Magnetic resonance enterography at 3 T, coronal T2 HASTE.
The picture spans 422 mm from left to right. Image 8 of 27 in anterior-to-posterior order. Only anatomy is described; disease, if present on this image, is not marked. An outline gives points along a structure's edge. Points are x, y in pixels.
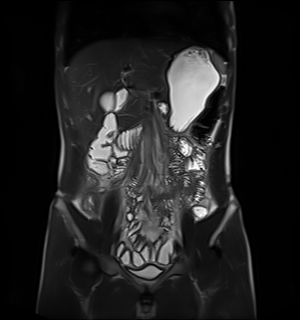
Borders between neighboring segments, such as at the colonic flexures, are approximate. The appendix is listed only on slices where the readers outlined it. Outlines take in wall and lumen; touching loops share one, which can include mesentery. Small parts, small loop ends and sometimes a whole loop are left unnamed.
The stomach is seen at outline (189, 46) (200, 46) (207, 49) (212, 62) (221, 76) (221, 79) (220, 83) (210, 96) (205, 109) (185, 131) (177, 133) (167, 125) (169, 107) (168, 85) (165, 78) (165, 71) (172, 56) (176, 52).
Duodenum, 3 separate parts: outline (120, 87) (125, 87) (130, 94) (123, 107) (118, 111) (114, 111) (114, 93); outline (138, 124) (141, 124) (142, 129) (137, 139) (134, 142) (133, 148) (130, 150) (120, 148) (115, 142) (119, 132) (125, 129) (132, 128); outline (158, 101) (163, 101) (166, 104) (166, 112) (163, 115) (159, 113) (157, 109) (156, 104).
The small intestine (jejunum and ileum) lies in 3 separate regions: outline (88, 196) (92, 197) (92, 203) (95, 206) (98, 213) (100, 215) (99, 218) (92, 215) (89, 212) (87, 208) (87, 197); outline (128, 155) (129, 156) (129, 161) (125, 170) (124, 178) (118, 179) (111, 176) (109, 166) (110, 159) (112, 157) (115, 159) (124, 158); outline (166, 127) (168, 127) (171, 131) (179, 136) (185, 136) (192, 142) (194, 141) (192, 145) (195, 148) (195, 152) (185, 160) (182, 169) (185, 172) (191, 173) (194, 170) (205, 169) (205, 193) (204, 196) (192, 206) (186, 203) (181, 203) (176, 197) (171, 214) (173, 222) (168, 232) (168, 237) (158, 247) (154, 260) (146, 262) (138, 267) (125, 265) (115, 255) (115, 248) (121, 241) (123, 241) (127, 247) (132, 248) (129, 240) (123, 232) (123, 229) (128, 222) (125, 216) (127, 212) (127, 201) (129, 198) (125, 192) (124, 185) (132, 178) (137, 179) (137, 188) (143, 195) (143, 200) (136, 205) (137, 210) (135, 217) (142, 223) (140, 231) (147, 238) (154, 239) (157, 236) (160, 217) (153, 209) (150, 196) (153, 192) (159, 193) (164, 189) (162, 180) (168, 171) (167, 166) (169, 162) (167, 146) (165, 145) (167, 137) (164, 133) (164, 129).
The cecum occupies outline (87, 191) (94, 191) (99, 198) (99, 207) (97, 209) (96, 206) (93, 203) (93, 197) (91, 195) (86, 197) (86, 208) (89, 213) (87, 213) (82, 208) (82, 197).
Ascending colon: outline (98, 132) (104, 136) (111, 145) (111, 156) (107, 161) (108, 171) (97, 178) (97, 186) (87, 190) (84, 187) (86, 182) (84, 179) (86, 175) (85, 157) (90, 143) (96, 137).
The transverse colon lies in 3 separate regions: outline (109, 112) (113, 112) (115, 114) (117, 127) (119, 131) (114, 142) (120, 149) (125, 149) (128, 151) (127, 155) (124, 157) (115, 158) (112, 156) (112, 145) (108, 141) (107, 138) (101, 134) (99, 131) (102, 126) (105, 115); outline (196, 149) (197, 150) (196, 151) (196, 158) (194, 160) (194, 161) (197, 164) (199, 164) (203, 159) (203, 151) (204, 151) (206, 154) (205, 159) (204, 160) (204, 165) (205, 166) (205, 168) (204, 169) (202, 169) (201, 168) (200, 169) (195, 169) (197, 167) (197, 166) (194, 163) (190, 165) (192, 163) (192, 160) (190, 158) (196, 152); outline (219, 89) (222, 92) (222, 103) (219, 107) (219, 117) (209, 136) (209, 139) (205, 139) (202, 142) (204, 147) (192, 137) (191, 128) (197, 118) (206, 109) (211, 96).
The sigmoid colon appears in 2 parts: outline (169, 237) (173, 238) (175, 250) (171, 257) (170, 262) (166, 265) (162, 265) (156, 262) (155, 258) (161, 244); outline (196, 204) (209, 205) (207, 214) (200, 219) (195, 219) (195, 217) (191, 211) (192, 207).